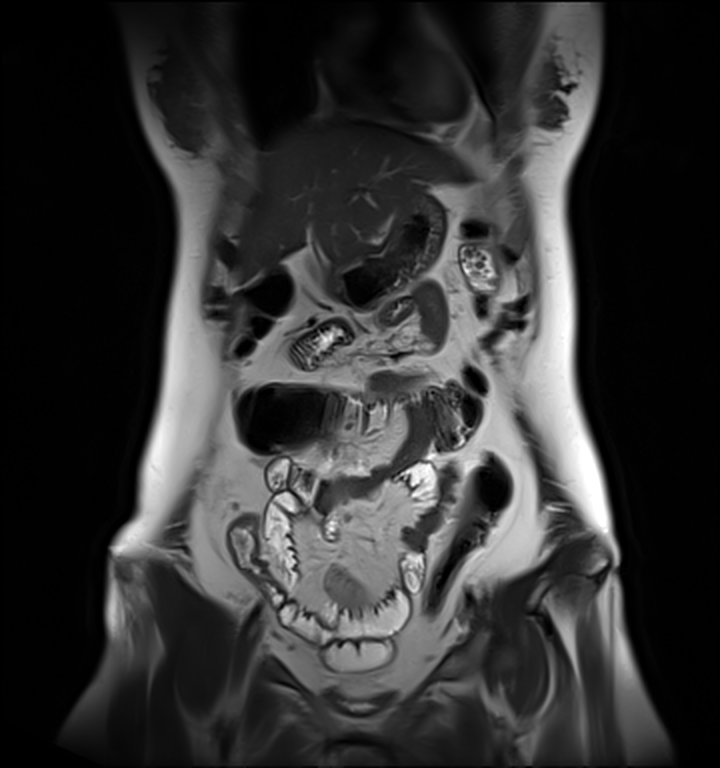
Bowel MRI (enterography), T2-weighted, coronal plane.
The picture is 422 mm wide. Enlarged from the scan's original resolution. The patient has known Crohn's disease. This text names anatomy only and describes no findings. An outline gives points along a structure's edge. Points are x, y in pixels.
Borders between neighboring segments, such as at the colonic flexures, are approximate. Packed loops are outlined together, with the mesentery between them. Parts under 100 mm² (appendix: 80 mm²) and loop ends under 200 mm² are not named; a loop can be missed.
The stomach is seen at outline 420,192 435,196 447,210 447,231 433,265 371,311 358,311 328,295 324,282 330,268 355,260 366,248 379,250 386,243 394,218.
The small bowel appears in 4 parts: outline 274,454 285,454 299,462 302,470 326,480 365,478 424,460 433,460 438,468 446,462 457,464 461,472 457,503 447,510 443,525 429,536 423,587 413,596 407,625 393,636 397,651 387,665 361,673 326,669 318,650 278,623 274,608 262,592 232,563 226,547 226,528 240,514 264,513 270,499 264,483 264,464, minus the area inside outline 384,482 403,484 411,501 421,506 415,523 399,530 405,551 397,558 397,583 377,601 366,603 360,582 345,567 332,563 323,574 323,589 329,601 319,611 306,609 292,595 302,577 292,535 294,520 300,516 315,518 321,537 333,544 340,537 340,522 334,517 334,510 350,500 369,498 and outline 270,558 275,560 275,563 277,564 277,571 272,569 272,566 270,565; outline 330,318 347,320 355,328 355,339 345,347 338,347 313,371 294,367 288,359 290,338 308,326; outline 380,370 417,374 423,376 426,384 441,385 414,391 387,403 368,401 356,392 363,392 370,374; outline 424,282 437,284 445,294 449,310 447,339 435,353 392,357 392,338 402,324 378,325 376,316 394,302 409,298.
Transverse colon, 3 separate parts: outline 276,264 285,266 295,282 295,303 291,311 257,342 255,351 245,361 236,363 230,352 244,325 244,304 238,294 266,268; outline 466,364 485,372 491,382 481,423 463,447 434,455 433,459 365,477 326,477 302,469 287,451 256,455 238,439 232,413 234,388 268,382 307,384 338,394 355,392 368,402 387,404 441,386 446,380 461,384 460,370; outline 466,216 479,216 497,226 495,243 501,252 503,273 501,285 491,298 489,315 483,319 476,317 474,296 458,263 462,243 458,226.
The descending colon lies at outline 486,448 505,462 503,467 511,476 513,493 487,543 476,549 464,541 454,522 472,474 486,461.
Sigmoid colon: outline 454,524 463,541 477,551 463,564 437,617 428,619 422,611 422,596 430,581 432,566.